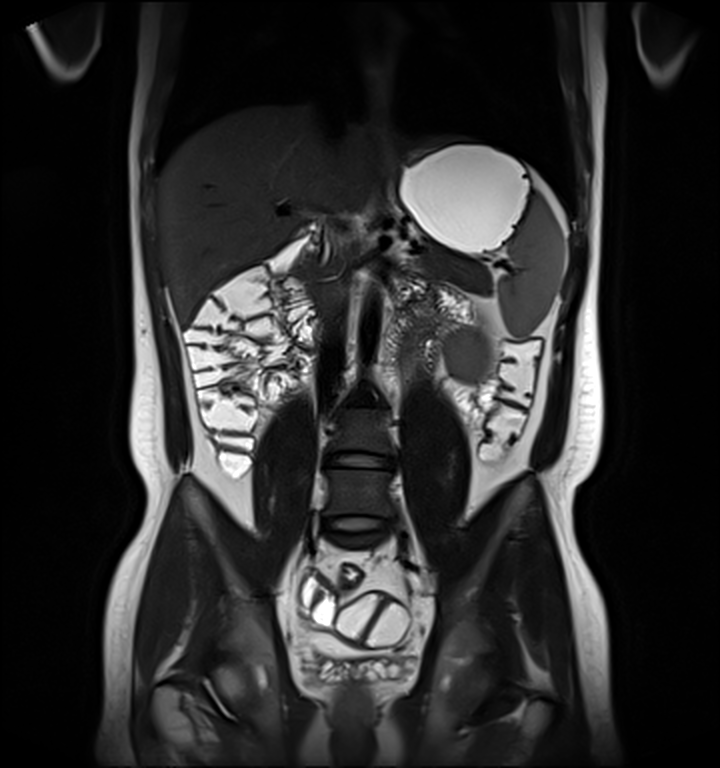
Coronal T2-weighted single-shot (HASTE) MR enterography.
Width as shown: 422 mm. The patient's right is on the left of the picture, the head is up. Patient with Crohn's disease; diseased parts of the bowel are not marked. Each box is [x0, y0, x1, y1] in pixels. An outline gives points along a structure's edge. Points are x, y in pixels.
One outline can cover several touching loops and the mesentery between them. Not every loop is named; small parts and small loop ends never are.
The slice passes through the stomach on the patient's left, the duodenum on the patient's right, the small bowel on both sides of the midline, the ascending colon on the patient's right, the descending colon on the patient's left, the sigmoid colon and the rectum.
{"stomach": "box [394, 142, 533, 255]", "duodenum": "outline 308,222 317,222 323,244 319,263 302,261 297,268 323,318 323,333 315,355 300,351 290,339 282,309 284,298 276,291 276,278 264,263", "small bowel": "outline 268,314 283,326 300,352 315,359 309,381 296,389 281,409 272,409 269,417 262,419 262,404 240,385 240,358 228,349 228,340 243,330 248,320; box [298, 568, 337, 627]; outline 414,270 430,282 449,282 463,290 473,304 473,323 450,329 441,336 433,367 424,363 419,351 414,353 399,372 399,389 392,391 380,375 384,340 398,301 396,280; box [454, 380, 497, 425]", "ascending colon": "outline 254,264 265,264 271,274 269,295 273,305 267,315 248,319 243,329 227,340 227,349 239,358 241,389 259,404 259,419 253,432 255,447 251,463 240,459 224,473 198,417 180,332 188,327 214,288", "descending colon": "outline 530,336 541,336 545,349 529,419 511,457 503,465 484,465 476,457 476,446 484,435 486,414 496,403 498,384 490,377 490,370 496,365 494,352 502,338 525,340", "sigmoid colon": "box [330, 590, 411, 651]; box [336, 562, 365, 595]", "rectum": "box [334, 684, 371, 719]"}